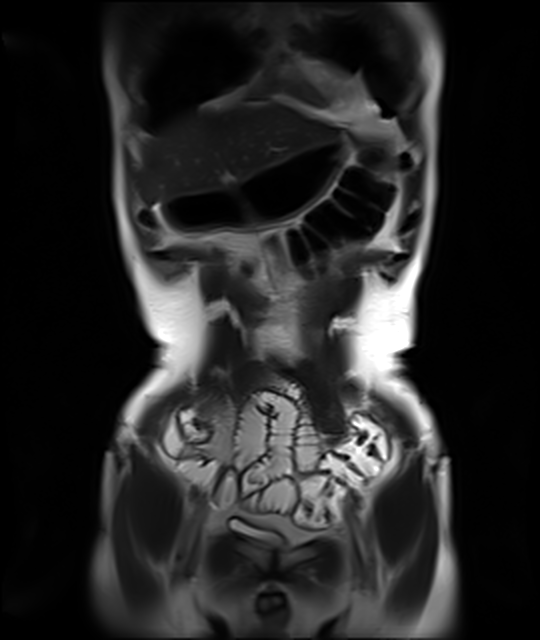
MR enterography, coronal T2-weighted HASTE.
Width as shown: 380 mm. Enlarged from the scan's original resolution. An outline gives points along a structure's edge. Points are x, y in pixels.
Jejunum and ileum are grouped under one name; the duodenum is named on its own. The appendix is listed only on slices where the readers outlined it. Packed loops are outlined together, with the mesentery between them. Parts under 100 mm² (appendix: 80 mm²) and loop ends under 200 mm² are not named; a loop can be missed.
This slice shows the stomach on both sides of the midline, the small intestine (jejunum and ileum) on both sides of the midline, the transverse colon and the sigmoid colon.
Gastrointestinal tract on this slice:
- Stomach: outline 334,138 345,146 347,157 343,165 327,191 289,219 243,227 182,231 172,227 164,217 164,204 178,196 241,184
- Small intestine (jejunum and ileum): outline 280,378 295,380 303,386 307,411 321,432 323,447 327,448 317,469 327,475 306,479 299,486 299,499 289,515 252,513 239,503 223,509 214,507 210,498 194,487 176,469 176,462 162,451 160,434 168,416 180,406 195,404 201,415 213,424 213,437 203,449 208,456 227,464 234,453 232,432 238,408 252,392 271,388
- Transverse colon: outline 366,148 381,148 385,152 385,173 397,188 383,227 367,243 346,243 343,247 330,249 325,257 312,257 303,269 296,267 286,249 286,230 297,228 304,214 332,193 340,174 355,164 358,154
- Sigmoid colon: outline 352,410 367,410 389,432 391,457 383,464 379,475 347,490 341,502 341,517 335,523 323,531 302,529 294,525 290,517 300,499 300,486 306,480 328,475 318,466